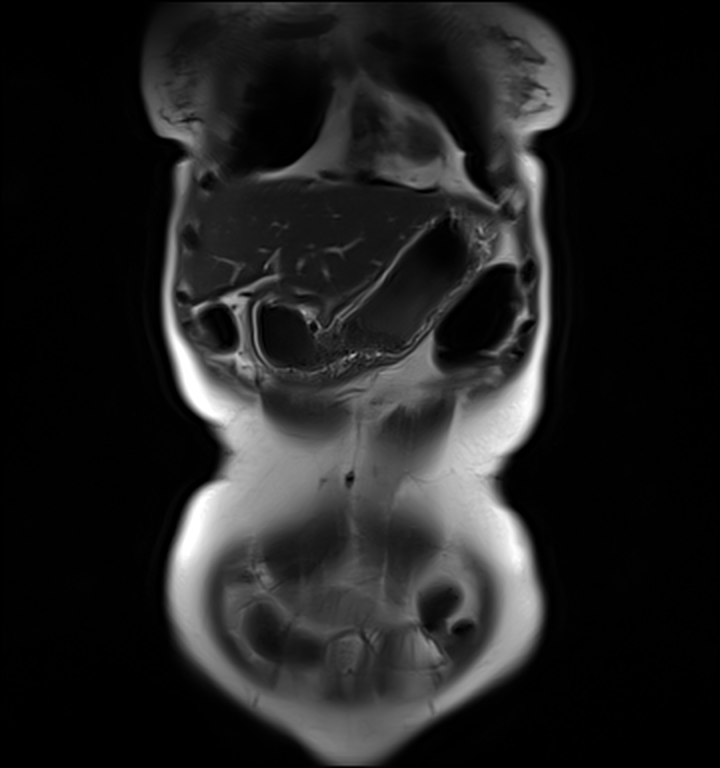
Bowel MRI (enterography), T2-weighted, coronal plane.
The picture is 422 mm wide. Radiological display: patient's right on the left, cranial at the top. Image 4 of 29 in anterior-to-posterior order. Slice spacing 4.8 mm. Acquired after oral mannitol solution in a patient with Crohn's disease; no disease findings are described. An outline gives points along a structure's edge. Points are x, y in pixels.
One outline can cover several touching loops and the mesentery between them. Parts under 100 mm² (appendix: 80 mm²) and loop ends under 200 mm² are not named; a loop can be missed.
The slice passes through the stomach on both sides of the midline, the small intestine on both sides of the midline, the transverse colon on both sides of the midline and the sigmoid colon to the left of the midline.
The stomach occupies outline 456,206 471,208 495,220 499,245 489,265 463,288 407,361 333,389 292,389 282,385 256,359 246,341 246,304 262,284 277,282 294,292 307,292 321,300 327,314 344,296 365,284 424,218.
The small intestine occupies outline 254,558 261,560 263,571 270,578 293,582 313,576 320,584 357,594 373,606 375,615 386,624 398,628 417,626 435,640 445,658 443,665 398,667 380,659 375,665 342,677 335,655 311,671 286,669 268,661 252,649 238,627 238,612 246,604 256,600 275,604 290,626 307,628 324,644 350,628 320,623 319,619 272,599 254,575.
The transverse colon lies in 2 separate regions: outline 222,304 235,318 239,334 239,343 235,347 218,343 200,321 200,312 205,312 208,306; outline 506,260 519,270 521,307 505,343 467,373 440,375 432,365 432,336 438,320 476,276.
The sigmoid colon appears in 2 parts: outline 436,584 459,586 463,601 457,611 447,616 443,633 428,635 420,615 420,600 424,590 427,592; outline 468,618 475,626 473,639 463,647 452,647 450,630 454,622.